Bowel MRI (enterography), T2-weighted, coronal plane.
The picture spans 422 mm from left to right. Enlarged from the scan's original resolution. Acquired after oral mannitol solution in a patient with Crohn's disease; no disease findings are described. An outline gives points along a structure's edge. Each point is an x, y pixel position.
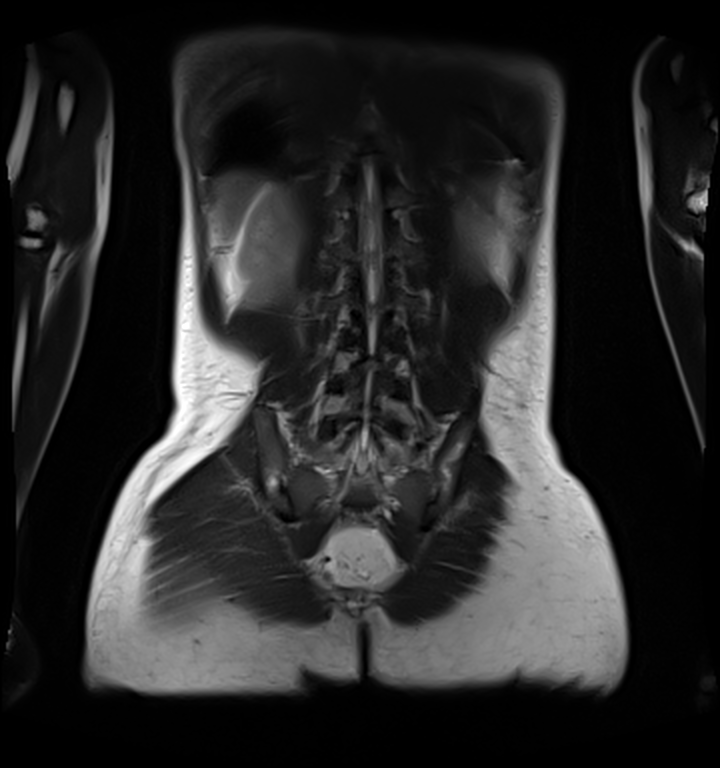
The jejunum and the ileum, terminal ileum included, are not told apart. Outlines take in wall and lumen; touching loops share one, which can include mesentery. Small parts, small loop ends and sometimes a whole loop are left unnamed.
Seen on this image: the rectum.
Rectum: outline 348,524 369,524 387,536 401,562 401,571 391,583 369,589 338,589 324,577 320,571 322,546 330,532.